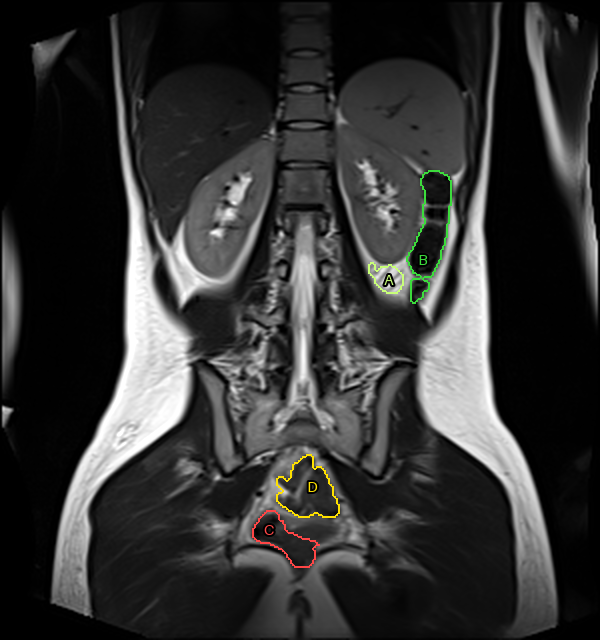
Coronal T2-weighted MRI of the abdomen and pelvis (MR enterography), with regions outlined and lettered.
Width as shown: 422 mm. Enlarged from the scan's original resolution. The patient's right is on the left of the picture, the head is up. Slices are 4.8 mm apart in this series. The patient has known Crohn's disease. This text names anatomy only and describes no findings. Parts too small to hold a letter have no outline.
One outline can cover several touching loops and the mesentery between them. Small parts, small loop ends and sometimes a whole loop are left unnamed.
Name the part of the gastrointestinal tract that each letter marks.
A: small bowel
B: descending colon
C: rectum
D: sigmoid colon